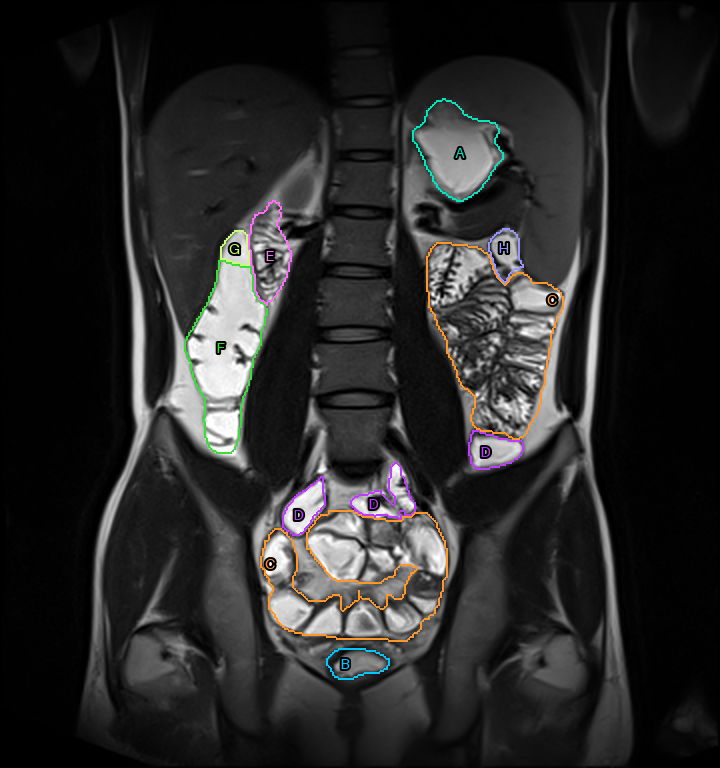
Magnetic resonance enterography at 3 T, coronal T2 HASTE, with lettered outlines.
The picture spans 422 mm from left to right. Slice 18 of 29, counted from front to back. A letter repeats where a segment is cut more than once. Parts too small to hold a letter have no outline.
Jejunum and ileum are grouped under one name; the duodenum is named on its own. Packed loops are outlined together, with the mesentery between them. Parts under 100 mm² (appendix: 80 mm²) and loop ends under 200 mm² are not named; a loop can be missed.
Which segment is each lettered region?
A: stomach
B: rectum
C: small bowel
D: sigmoid colon
E: duodenum
F: ascending colon
G: transverse colon
H: descending colon